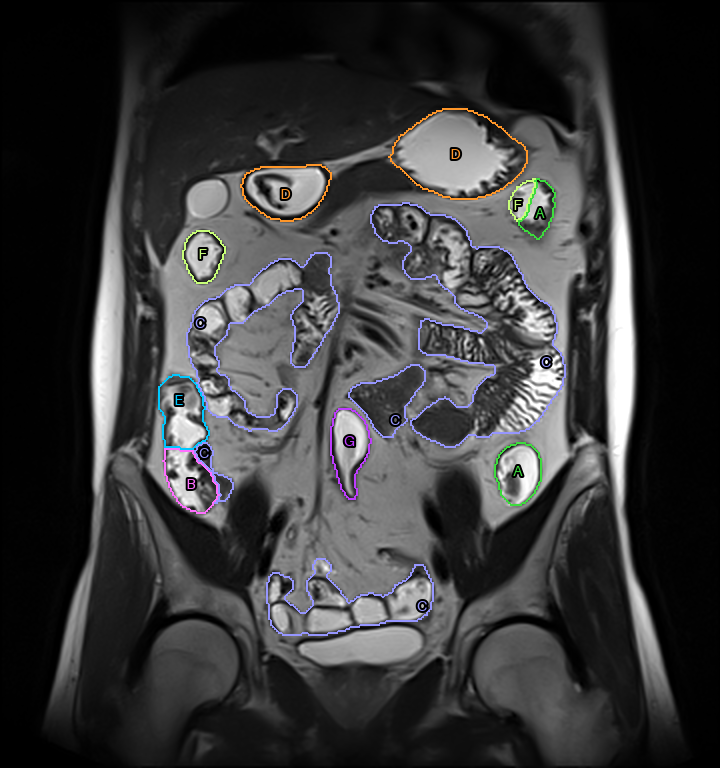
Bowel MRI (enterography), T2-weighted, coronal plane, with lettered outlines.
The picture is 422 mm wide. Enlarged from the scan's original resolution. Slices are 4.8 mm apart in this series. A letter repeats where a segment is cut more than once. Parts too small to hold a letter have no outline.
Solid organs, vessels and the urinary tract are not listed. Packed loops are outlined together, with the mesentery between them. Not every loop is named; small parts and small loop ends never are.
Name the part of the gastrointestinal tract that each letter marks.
A: descending colon
B: cecum
C: small intestine (jejunum and ileum)
D: stomach
E: ascending colon
F: transverse colon
G: sigmoid colon